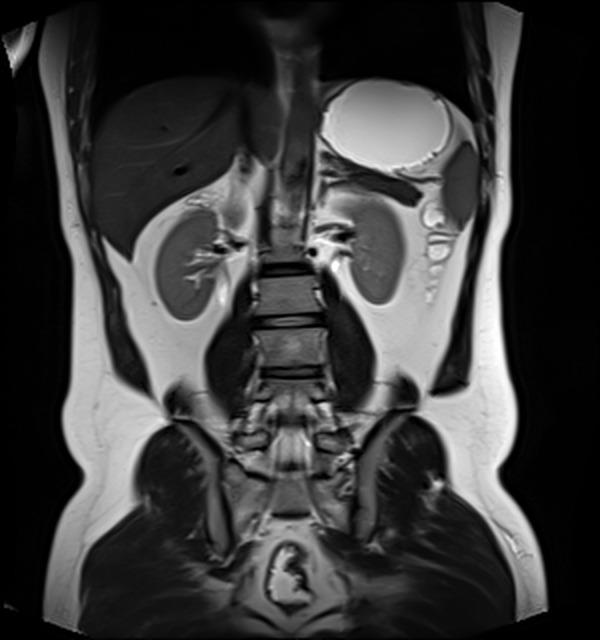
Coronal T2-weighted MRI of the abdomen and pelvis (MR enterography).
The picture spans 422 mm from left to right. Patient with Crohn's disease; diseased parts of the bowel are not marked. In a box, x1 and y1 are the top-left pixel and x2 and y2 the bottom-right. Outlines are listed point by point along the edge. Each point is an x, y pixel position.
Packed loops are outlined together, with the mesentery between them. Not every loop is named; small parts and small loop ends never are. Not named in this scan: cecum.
Seen on this image: the stomach to the left of the midline, the duodenum to the right of the midline, the descending colon to the left of the midline and the rectum.
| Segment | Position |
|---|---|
| stomach | box x1=318 y1=76 x2=453 y2=175 |
| duodenum | box x1=184 y1=192 x2=219 y2=207 |
| descending colon | outline 426,198 439,198 447,215 461,224 453,251 435,280 435,293 431,299 426,297 428,286 432,283 432,274 428,269 430,264 424,255 426,228 420,223 420,208 |
| rectum | box x1=264 y1=542 x2=315 y2=615 |